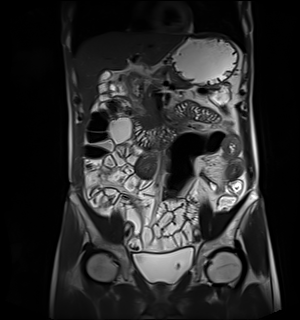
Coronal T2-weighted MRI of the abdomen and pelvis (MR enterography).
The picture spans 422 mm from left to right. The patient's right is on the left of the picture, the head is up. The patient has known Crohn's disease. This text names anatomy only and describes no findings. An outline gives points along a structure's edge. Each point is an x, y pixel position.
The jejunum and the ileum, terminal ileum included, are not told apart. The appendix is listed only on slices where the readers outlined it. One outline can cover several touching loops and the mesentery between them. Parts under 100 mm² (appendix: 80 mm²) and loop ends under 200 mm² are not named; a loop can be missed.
The stomach is seen at outline 189,36 198,38 217,37 230,42 238,52 239,57 237,66 232,74 223,81 204,86 192,85 188,81 182,79 172,66 170,55.
The duodenum appears in 3 parts: outline 130,72 136,72 141,74 143,79 143,86 141,88 140,97 135,97 129,91 129,88 126,84 126,77; outline 131,117 139,120 145,129 156,128 163,124 170,123 176,127 177,135 175,139 168,145 166,145 164,148 160,150 148,150 134,141 132,137 133,120; outline 184,100 186,101 188,107 187,116 184,119 172,119 173,107 175,104.
The small bowel lies in 3 separate regions: outline 122,143 127,145 135,155 144,155 147,151 149,151 156,157 156,168 150,178 153,178 157,184 151,225 156,221 156,209 162,198 165,200 169,198 181,199 188,193 191,184 197,177 198,189 196,196 199,211 199,244 166,253 153,253 147,251 131,253 126,249 122,242 125,222 122,215 118,211 114,210 109,216 102,217 90,206 85,191 85,185 82,180 84,168 82,161 85,158 93,160 102,159 102,157 111,152 115,146, excluding the area inside outline 99,175 103,181 106,180 112,183 119,183 126,192 122,192 119,189 118,190 112,186 104,186 98,177, outline 134,193 134,194 135,195 135,197 132,194 129,194 133,194 and outline 137,200 137,201 138,202 139,203 141,205 141,207 142,208 142,209 141,208 139,206 139,204 137,202; outline 187,99 195,101 202,106 210,108 219,115 220,120 218,122 211,121 207,123 193,120 187,121 186,118 189,112 188,103 185,100; outline 224,120 235,124 233,131 240,137 240,155 243,166 243,171 240,178 243,182 243,185 238,194 225,193 224,191 224,185 227,181 225,176 227,161 221,155 221,149 226,138 225,132 227,129 225,127 226,124 223,122.
The ascending colon lies at outline 121,73 124,75 125,87 130,98 130,114 128,117 122,117 111,121 107,126 106,134 115,142 114,148 99,159 87,158 82,151 82,147 84,145 84,136 88,123 87,120 90,116 89,108 95,102 96,99 99,102 99,110 105,110 108,107 105,105 107,101 111,100 108,97 108,82 111,83 114,80 115,81.
Transverse colon, 2 separate parts: outline 113,73 117,73 118,77 116,79 115,78 111,82 107,82 107,97 110,100 105,102 104,105 107,107 105,109 99,109 100,102 96,98 97,95 92,96 90,92 96,88 102,82 107,82 107,79; outline 122,118 130,118 130,137 135,143 137,143 140,147 146,151 144,154 135,154 131,150 130,147 123,142 120,142 115,145 116,142 107,134 108,126 110,123.
Descending colon: outline 222,82 229,82 231,84 231,98 225,105 228,110 227,114 224,114 221,111 220,107 212,103 208,99 207,95 200,94 196,90 197,87 214,85.
Sigmoid colon, 3 separate parts: outline 191,131 203,133 219,131 223,133 225,137 223,139 223,144 214,152 197,156 194,161 193,176 191,179 186,182 176,196 165,199 162,196 167,174 165,165 170,159 166,153 166,149 176,139 178,135; outline 201,171 202,171 204,175 207,178 208,178 212,182 215,182 216,183 216,184 217,185 217,191 215,193 214,193 210,189 207,183 205,182 201,178 201,177 200,176 200,172; outline 223,194 234,194 237,196 237,200 229,209 217,210 217,199.